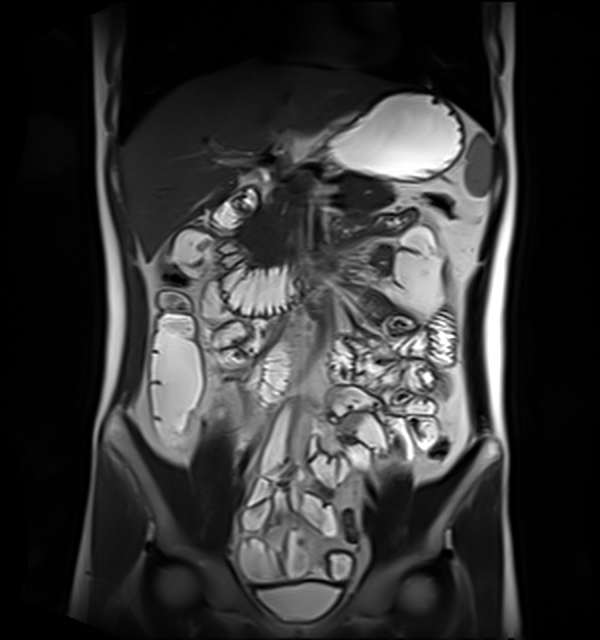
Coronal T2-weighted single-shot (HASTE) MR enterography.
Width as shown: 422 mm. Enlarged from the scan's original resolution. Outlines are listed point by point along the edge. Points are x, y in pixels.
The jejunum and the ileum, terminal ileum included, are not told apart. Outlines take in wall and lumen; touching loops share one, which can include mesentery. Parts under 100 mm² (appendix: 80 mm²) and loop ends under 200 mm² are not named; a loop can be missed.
Seen on this image: the stomach, the duodenum on both sides of the midline, the jejunum/ileum on both sides of the midline, the cecum to the right of the midline, the ascending colon to the right of the midline, the transverse colon on both sides of the midline, the descending colon to the left of the midline and the sigmoid colon to the left of the midline.
Bowel segments:
- Stomach: outline (392, 90) (439, 94) (461, 112) (465, 122) (465, 145) (461, 157) (447, 171) (423, 185) (393, 181) (378, 183) (366, 179) (332, 165) (322, 147) (324, 138) (337, 132)
- Duodenum: outline (244, 184) (259, 186) (261, 201) (237, 230) (237, 243) (249, 250) (252, 264) (266, 268) (306, 252) (327, 248) (330, 245) (328, 220) (332, 216) (359, 218) (390, 210) (401, 212) (411, 204) (419, 208) (421, 217) (410, 223) (411, 227) (401, 237) (376, 237) (352, 247) (339, 260) (335, 271) (314, 283) (305, 299) (283, 317) (242, 317) (228, 311) (222, 303) (216, 280) (224, 270) (218, 263) (220, 256) (214, 247) (216, 242) (208, 218) (212, 208) (224, 196)
- Jejunum/ileum: outline (376, 238) (393, 248) (393, 257) (389, 262) (389, 275) (376, 275) (369, 282) (369, 289) (374, 294) (385, 298) (420, 326) (429, 322) (442, 308) (453, 310) (457, 318) (457, 361) (443, 368) (451, 372) (453, 387) (445, 401) (437, 402) (437, 417) (443, 431) (437, 434) (431, 445) (418, 449) (413, 459) (404, 461) (396, 455) (379, 465) (374, 461) (367, 469) (352, 467) (333, 490) (331, 499) (327, 500) (331, 502) (331, 511) (339, 526) (335, 539) (318, 533) (301, 511) (276, 519) (263, 532) (267, 541) (283, 554) (290, 528) (298, 529) (294, 519) (297, 518) (303, 530) (303, 545) (312, 556) (323, 560) (330, 554) (343, 552) (353, 558) (351, 577) (345, 585) (315, 577) (290, 579) (285, 583) (246, 581) (236, 563) (244, 521) (240, 510) (248, 505) (256, 487) (262, 450) (278, 404) (260, 407) (260, 394) (255, 389) (238, 389) (218, 377) (218, 366) (208, 349) (210, 328) (208, 322) (198, 315) (200, 294) (206, 282) (213, 280) (228, 312) (242, 318) (269, 320) (263, 328) (260, 358) (276, 342) (282, 338) (287, 340) (291, 352) (289, 377) (277, 403) (299, 396) (287, 432) (287, 453) (305, 470) (307, 479) (303, 485) (322, 500) (327, 500) (324, 490) (308, 471) (306, 450) (310, 432) (317, 432) (322, 450) (331, 448) (335, 454) (342, 449) (338, 434) (330, 427) (324, 411) (328, 391) (326, 364) (334, 339) (334, 288) (331, 285) (326, 287) (319, 299) (314, 297) (314, 290) (322, 280) (340, 269) (340, 260) (350, 250)
- Cecum: outline (154, 418) (187, 420) (191, 422) (191, 435) (183, 445) (160, 449) (150, 431) (150, 422)
- Ascending colon: outline (156, 256) (161, 256) (166, 266) (173, 264) (180, 274) (193, 282) (191, 289) (177, 290) (185, 292) (195, 304) (195, 319) (199, 324) (197, 339) (205, 352) (207, 366) (207, 387) (191, 421) (177, 417) (152, 419) (146, 405) (146, 352) (152, 339) (154, 318) (158, 315) (154, 307) (154, 292) (160, 289) (154, 273)
- Transverse colon: outline (188, 224) (205, 228) (213, 234) (215, 242) (209, 271) (199, 281) (186, 277) (174, 267) (173, 261) (164, 259) (170, 238); outline (416, 222) (433, 226) (439, 243) (449, 254) (445, 270) (449, 293) (445, 307) (423, 325) (414, 323) (411, 317) (370, 289) (370, 282) (376, 276) (390, 275) (394, 250) (412, 227) (410, 224)
- Descending colon: outline (420, 190) (449, 192) (455, 200) (455, 211) (461, 219) (448, 219) (441, 209) (434, 209) (424, 203) (420, 199)
- Sigmoid colon: outline (346, 506) (353, 510) (359, 526) (359, 539) (355, 543) (346, 543) (340, 531) (340, 512); outline (446, 434) (451, 440) (449, 457) (441, 461) (424, 459) (436, 438)